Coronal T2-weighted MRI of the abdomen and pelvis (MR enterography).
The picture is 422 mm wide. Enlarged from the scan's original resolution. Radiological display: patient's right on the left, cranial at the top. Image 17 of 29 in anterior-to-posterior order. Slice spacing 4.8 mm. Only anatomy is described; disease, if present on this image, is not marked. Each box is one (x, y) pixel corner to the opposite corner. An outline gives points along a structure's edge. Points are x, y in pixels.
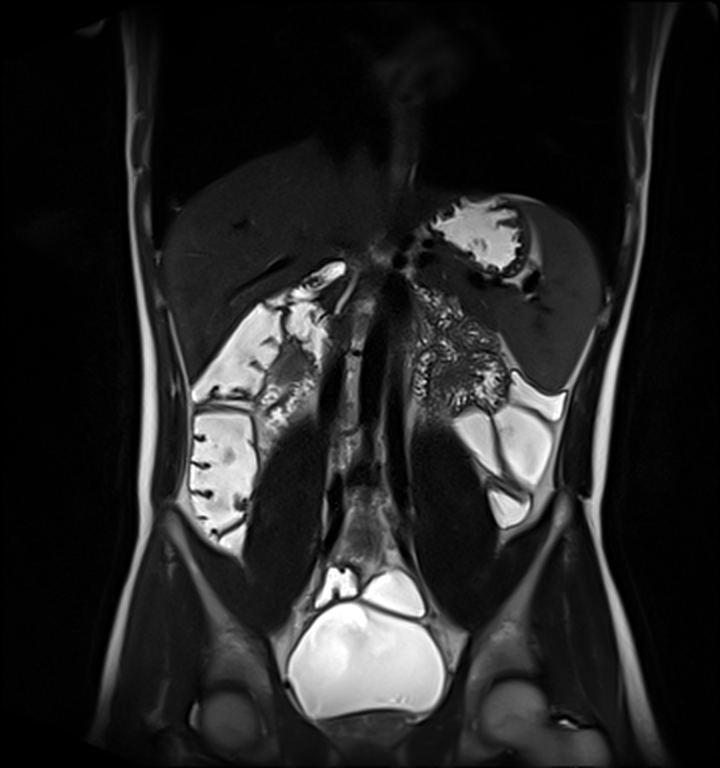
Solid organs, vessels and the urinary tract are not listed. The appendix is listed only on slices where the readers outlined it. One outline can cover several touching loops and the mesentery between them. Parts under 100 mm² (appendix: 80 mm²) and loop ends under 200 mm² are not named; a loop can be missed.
Seen on this image: the stomach to the left of the midline, the duodenum on both sides of the midline, the small bowel on both sides of the midline, the cecum to the right of the midline, the ascending colon to the right of the midline, the descending colon to the left of the midline and the sigmoid colon.
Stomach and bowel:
- Stomach: box (426, 194) to (531, 277)
- Duodenum: outline 332,258 345,260 347,273 323,294 323,303 333,314 333,347 323,360 321,373 316,373 300,348 284,339 282,308 286,292 316,266; outline 416,286 439,294 441,305 433,312 431,335 427,345 413,356 410,365 408,358 412,345 412,322 424,315 424,308 416,295
- Small bowel: box (256, 374) to (313, 435); box (310, 562) to (361, 611); box (410, 296) to (509, 419)
- Cecum: outline 244,504 247,504 247,533 241,553 232,555 208,539 200,520 231,518
- Ascending colon: box (186, 292) to (285, 519)
- Descending colon: outline 484,476 507,484 526,498 537,498 537,507 523,527 509,531 496,529 482,491; outline 514,368 521,370 523,379 544,394 567,392 563,415 555,427 531,407 510,405 508,384 510,370
- Sigmoid colon: box (358, 566) to (429, 621); outline 506,400 510,406 539,412 553,426 555,451 561,454 563,463 543,476 537,497 526,497 507,483 488,477 486,474 496,476 466,457 452,431 452,420 460,408 477,404 489,414 490,408 499,408